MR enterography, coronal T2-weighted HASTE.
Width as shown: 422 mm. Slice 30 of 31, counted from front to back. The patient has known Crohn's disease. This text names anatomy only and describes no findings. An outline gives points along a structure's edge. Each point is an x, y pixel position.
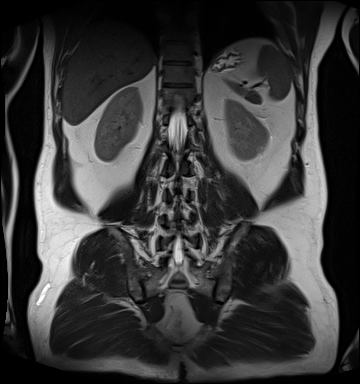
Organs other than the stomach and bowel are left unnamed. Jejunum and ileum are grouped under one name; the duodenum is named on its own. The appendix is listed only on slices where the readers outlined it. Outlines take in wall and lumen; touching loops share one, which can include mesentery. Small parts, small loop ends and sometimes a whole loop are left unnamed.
Seen on this image: the stomach to the left of the midline and the rectum.
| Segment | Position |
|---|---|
| stomach | outline 229,48 235,48 243,56 243,60 238,68 223,73 218,73 209,69 210,64 221,53 223,53 |
| rectum | outline 172,304 176,304 181,310 181,316 179,318 181,323 177,328 168,330 165,327 165,324 170,311 169,307 |